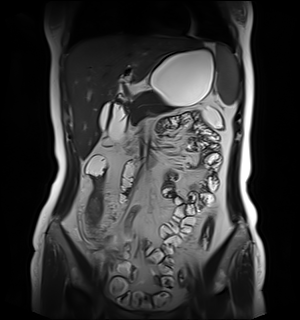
Coronal T2-weighted MRI of the abdomen and pelvis (MR enterography).
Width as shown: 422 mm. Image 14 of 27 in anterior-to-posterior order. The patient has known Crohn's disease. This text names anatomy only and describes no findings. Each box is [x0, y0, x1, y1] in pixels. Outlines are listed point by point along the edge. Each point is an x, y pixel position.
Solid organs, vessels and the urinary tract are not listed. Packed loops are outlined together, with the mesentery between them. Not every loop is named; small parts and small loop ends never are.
Seen on this image: the stomach on both sides, the duodenum, the small intestine on both sides, the cecum on the right side, the ascending colon on the right side, the transverse colon on both sides, the descending colon on the left side and the sigmoid colon on the left side.
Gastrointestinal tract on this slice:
- Stomach: box [106, 100, 128, 141]; box [148, 47, 215, 107]
- Duodenum: box [154, 119, 164, 134]
- Small intestine: outline 193,110 198,110 201,120 220,136 219,143 221,147 222,163 217,172 219,186 214,192 215,200 210,206 204,206 200,212 195,215 196,222 188,238 180,246 174,249 172,255 174,259 172,266 174,285 172,288 167,289 171,294 170,299 160,307 149,310 121,306 116,302 116,298 109,293 107,283 114,275 120,274 116,270 116,266 124,259 123,253 124,245 126,243 128,243 130,246 128,260 137,270 136,277 129,283 126,289 130,291 140,290 149,294 153,294 163,289 154,281 154,275 160,274 158,267 155,263 151,263 145,258 142,247 145,238 151,242 153,247 161,245 163,240 159,235 158,229 162,224 170,219 176,206 170,198 165,198 161,194 161,187 165,174 169,170 177,173 178,178 174,182 175,192 184,200 187,199 187,194 192,190 189,187 195,183 198,185 200,181 207,176 206,168 201,166 189,168 187,166 187,165 195,166 199,162 199,151 187,151 185,149 188,138 196,135 189,131 188,128 184,126 180,126 176,129 166,129 164,131 165,127 162,118; outline 130,159 138,159 141,162 141,165 136,173 137,178 134,180 133,185 130,189 127,201 125,203 120,203 119,194 121,192 121,172 124,164; outline 134,204 139,204 141,206 141,209 135,215 132,221 130,229 131,236 127,237 125,235 125,219
- Cecum: box [86, 225, 99, 235]
- Ascending colon: box [85, 172, 105, 225]
- Transverse colon: box [84, 154, 107, 174]; box [200, 105, 225, 130]
- Descending colon: box [200, 211, 215, 241]
- Sigmoid colon: box [177, 269, 185, 287]; outline 200,238 206,242 208,242 211,240 209,248 207,250 201,249 199,245 199,239